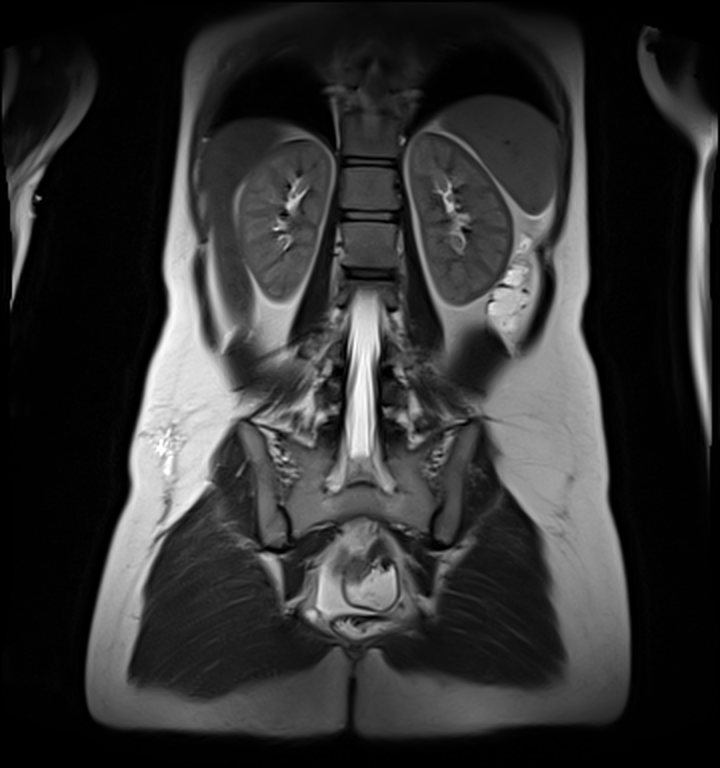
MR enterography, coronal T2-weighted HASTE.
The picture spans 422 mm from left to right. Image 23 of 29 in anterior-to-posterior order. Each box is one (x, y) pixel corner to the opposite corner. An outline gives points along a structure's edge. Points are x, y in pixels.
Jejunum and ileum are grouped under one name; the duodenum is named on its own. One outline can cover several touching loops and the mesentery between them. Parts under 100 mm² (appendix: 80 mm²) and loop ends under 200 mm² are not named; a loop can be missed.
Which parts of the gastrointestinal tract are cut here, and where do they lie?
The descending colon occupies outline 520,232 531,236 529,299 513,329 502,331 486,319 484,304 488,292 508,265 514,240.
The rectum appears in 2 parts: box (332, 614) to (393, 641); box (340, 550) to (399, 609).